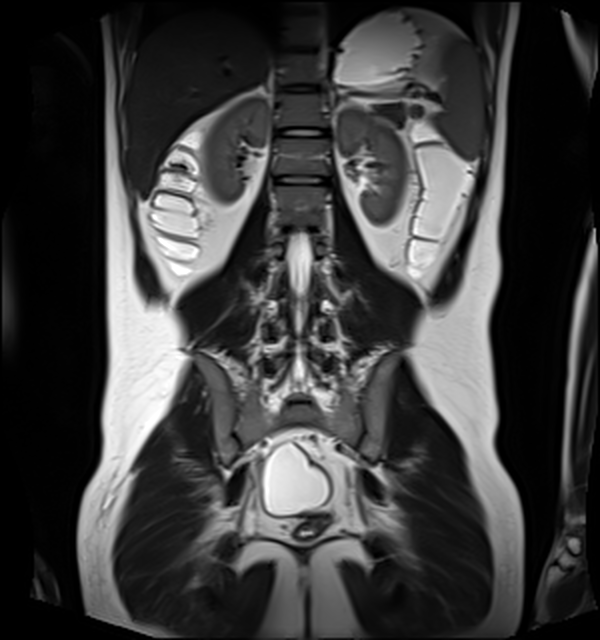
Bowel MRI (enterography), T2-weighted, coronal plane.
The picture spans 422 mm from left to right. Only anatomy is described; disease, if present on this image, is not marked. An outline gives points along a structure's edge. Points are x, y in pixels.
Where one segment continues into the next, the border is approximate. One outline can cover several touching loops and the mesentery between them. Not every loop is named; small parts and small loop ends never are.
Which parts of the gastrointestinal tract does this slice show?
The slice passes through the stomach on the patient's left, the ascending colon on the patient's right, the descending colon on the patient's left, the sigmoid colon and the rectum.
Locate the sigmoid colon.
Outline 296,434 315,436 319,440 323,457 320,459 302,449 292,439.
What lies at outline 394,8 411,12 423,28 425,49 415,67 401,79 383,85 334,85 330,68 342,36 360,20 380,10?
Stomach.
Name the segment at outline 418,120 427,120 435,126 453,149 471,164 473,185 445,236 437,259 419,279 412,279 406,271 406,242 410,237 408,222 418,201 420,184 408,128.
Descending colon.